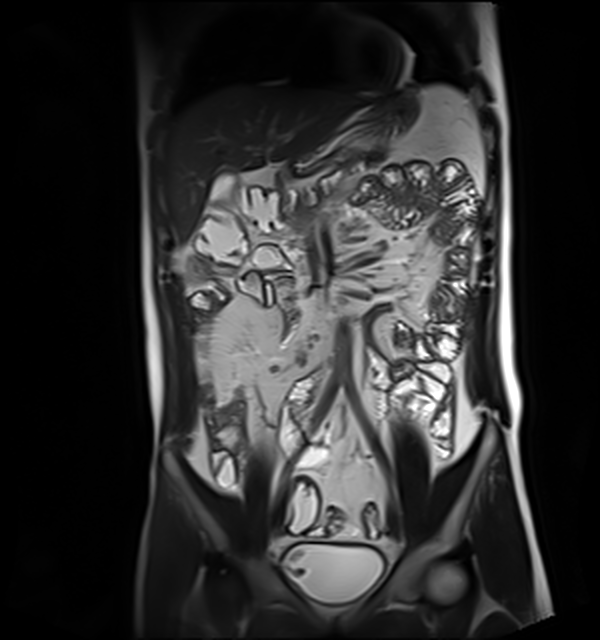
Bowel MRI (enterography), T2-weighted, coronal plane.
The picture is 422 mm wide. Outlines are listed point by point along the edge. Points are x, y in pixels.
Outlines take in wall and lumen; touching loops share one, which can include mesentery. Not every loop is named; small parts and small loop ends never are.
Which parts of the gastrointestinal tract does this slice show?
Seen on this image: the stomach on both sides, the small intestine on both sides, the ascending colon on the right side, the transverse colon on both sides and the sigmoid colon.
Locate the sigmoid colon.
Outline 294,474 309,476 321,490 321,515 316,526 321,526 328,519 326,506 337,504 357,531 353,535 342,531 325,539 312,539 309,535 290,537 284,529 284,520 288,488; outline 364,502 375,502 379,508 379,541 368,541 360,527 360,508; outline 450,378 455,380 455,445 451,457 442,461 428,436 430,420 446,393 446,384.
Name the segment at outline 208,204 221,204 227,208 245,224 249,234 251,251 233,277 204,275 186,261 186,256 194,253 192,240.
Ascending colon.
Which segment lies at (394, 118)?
Stomach.
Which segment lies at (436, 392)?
Small intestine.